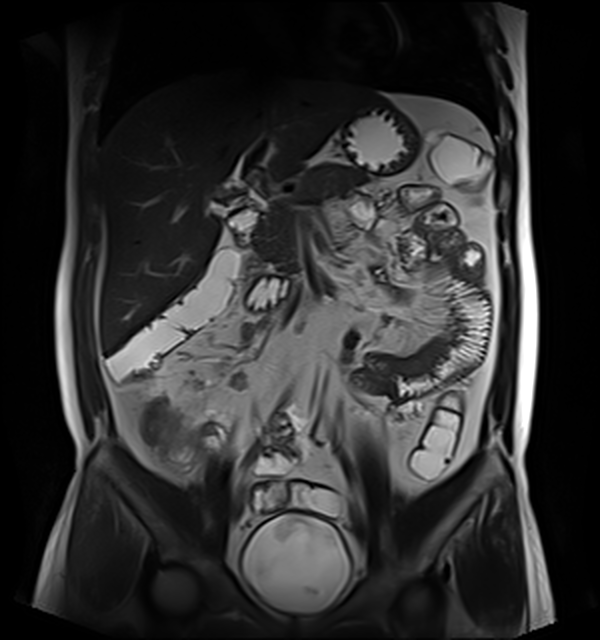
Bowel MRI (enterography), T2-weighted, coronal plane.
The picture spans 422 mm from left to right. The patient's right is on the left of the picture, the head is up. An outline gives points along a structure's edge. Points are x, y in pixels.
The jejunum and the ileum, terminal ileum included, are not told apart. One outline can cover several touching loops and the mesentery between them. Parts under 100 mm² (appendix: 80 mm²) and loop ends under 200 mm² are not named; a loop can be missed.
This slice shows the stomach on the left side, the duodenum, the small intestine (jejunum and ileum) on both sides, the appendix on the right side, the cecum on the right side, the ascending colon on the right side, the transverse colon on the left side, the descending colon on the left side and the sigmoid colon.
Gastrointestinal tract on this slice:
- Stomach: outline 384,98 413,122 421,136 421,149 415,161 395,175 374,175 364,171 346,157 340,143 344,124
- Duodenum: outline 246,202 255,202 259,206 261,219 253,232 251,243 247,247 240,247 226,225 226,216; outline 250,256 255,256 266,272 295,278 301,286 299,295 289,305 271,313 246,311 242,305 246,287 244,262
- Small intestine (jejunum and ileum): outline 160,394 169,398 173,413 179,414 179,421 173,426 173,431 178,436 187,436 190,432 199,430 204,436 215,434 221,444 221,449 217,451 202,449 199,454 199,467 185,473 176,473 160,463 160,446 164,441 160,426 156,425 155,431 150,433 142,417 146,402; outline 288,402 297,402 307,412 311,422 311,445 303,459 285,476 289,505 269,515 256,515 248,505 250,486 258,479 250,464 264,443 264,430 270,414; outline 350,328 355,328 361,337 355,348 353,361 349,365 342,365 342,338; outline 402,184 437,186 441,197 459,212 459,227 465,237 483,248 485,289 493,304 493,325 487,357 471,374 467,385 444,387 423,398 423,411 419,417 403,423 388,423 384,419 388,400 381,395 368,395 354,389 348,383 350,370 362,363 366,352 385,352 394,356 413,354 442,331 448,317 448,308 442,298 430,291 426,270 406,273 398,263 396,236 412,223 412,218 390,213 373,229 364,231 358,229 348,215 348,204 354,192 375,192 382,188 395,190
- Appendix: outline 142,422 145,422 145,427 150,434 156,431 156,426 159,426 161,435 159,439 155,440 155,445 150,445 146,441 142,433; outline 206,422 219,422 229,432 229,441 222,441 217,433 200,433 200,424
- Cecum: outline 118,350 125,352 135,371 147,379 127,385 114,385 104,371 102,360 104,356
- Ascending colon: outline 224,244 239,248 243,254 243,273 235,282 235,293 227,309 168,353 151,377 140,375 128,354 120,348 140,326 191,288 198,276 204,273 210,254
- Transverse colon: outline 432,132 451,132 459,136 459,139 437,149 428,149 426,136
- Descending colon: outline 452,388 463,390 465,394 465,419 459,436 461,447 453,457 438,457 422,447 418,438 436,398; outline 460,138 475,142 493,156 493,171 487,185 477,193 466,193 444,183 428,163 432,155 428,150 437,150
- Sigmoid colon: outline 292,478 303,478 337,490 345,500 345,513 339,519 330,519 313,511 294,509 288,503 286,489; outline 416,444 438,458 455,457 437,479 424,481 412,475 406,465 408,454